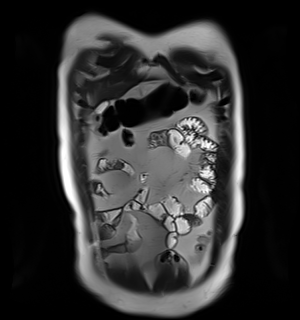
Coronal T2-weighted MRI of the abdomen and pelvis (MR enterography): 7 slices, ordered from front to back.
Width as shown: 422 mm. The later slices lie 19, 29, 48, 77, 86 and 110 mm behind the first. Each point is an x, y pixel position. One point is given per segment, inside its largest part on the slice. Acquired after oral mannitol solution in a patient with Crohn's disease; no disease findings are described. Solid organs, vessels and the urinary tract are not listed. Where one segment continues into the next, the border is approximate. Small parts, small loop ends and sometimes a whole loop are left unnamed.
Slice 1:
Small intestine (207, 145), transverse colon (167, 99), sigmoid colon (199, 249).
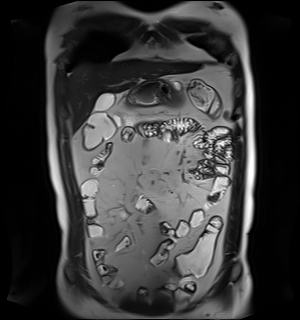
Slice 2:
Stomach (156, 93), small intestine (220, 180), ascending colon (91, 137), transverse colon (108, 125), descending colon (214, 110), sigmoid colon (196, 262).
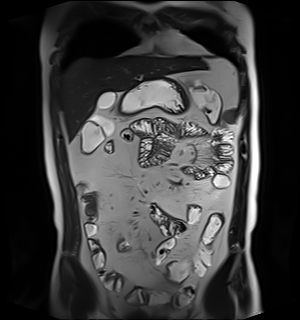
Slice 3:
Stomach (165, 93), small intestine (216, 181), cecum (93, 212), ascending colon (91, 136), transverse colon (203, 96), descending colon (213, 113), sigmoid colon (177, 272).
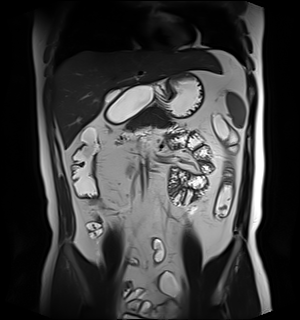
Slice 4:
Stomach (182, 95), small intestine (199, 180), appendix (98, 218), cecum (93, 203), ascending colon (84, 182), descending colon (228, 136), sigmoid colon (167, 283).
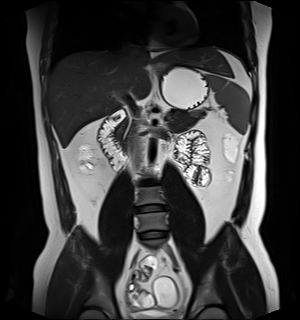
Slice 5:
Stomach (184, 88), duodenum (111, 147), small intestine (190, 173), ascending colon (85, 155), descending colon (231, 144), sigmoid colon (165, 290).
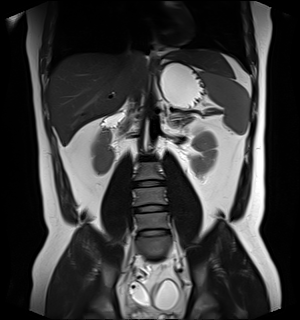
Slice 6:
Stomach (180, 85), duodenum (111, 123), small intestine (145, 299), rectum (164, 296).
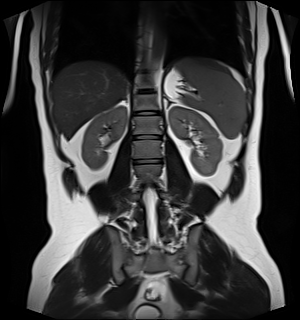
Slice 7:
Stomach (173, 85), rectum (145, 311).
Summary: stomach (slices 2, 3, 4, 5, 6 and 7); duodenum (slices 5 and 6); small intestine (slices 1, 2, 3, 4, 5 and 6); appendix (slice 4); cecum (slices 3 and 4); ascending colon (slices 2, 3, 4 and 5); transverse colon (slices 1, 2 and 3); descending colon (slices 2, 3, 4 and 5); sigmoid colon (slices 1, 2, 3, 4 and 5); rectum (slices 6 and 7).